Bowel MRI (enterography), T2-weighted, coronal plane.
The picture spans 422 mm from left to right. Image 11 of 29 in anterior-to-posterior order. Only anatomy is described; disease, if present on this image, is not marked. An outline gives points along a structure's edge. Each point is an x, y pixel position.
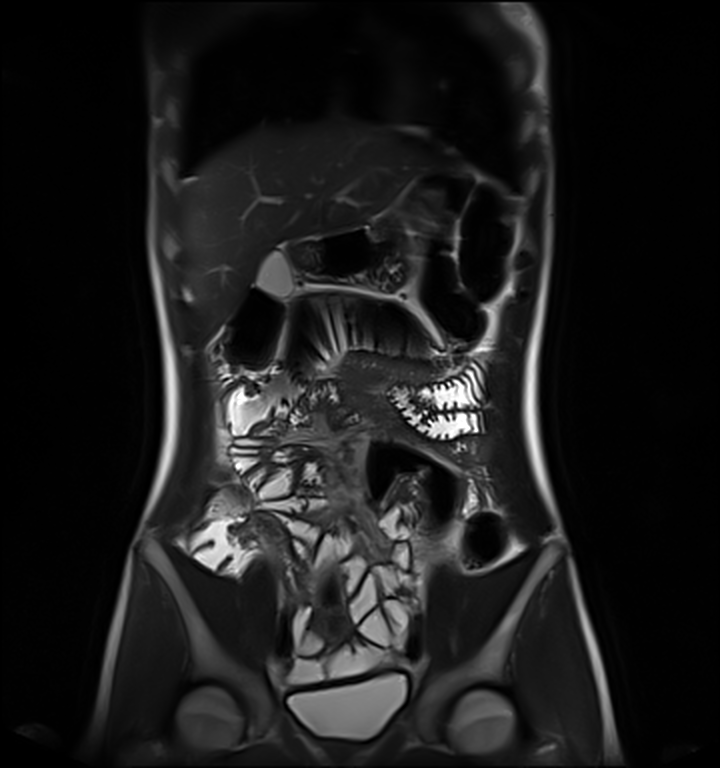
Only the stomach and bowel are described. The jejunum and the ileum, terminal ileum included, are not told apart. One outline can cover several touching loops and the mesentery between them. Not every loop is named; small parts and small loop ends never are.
The stomach is seen at outline 414,188 435,188 441,192 451,231 429,250 401,289 384,293 359,285 314,283 290,263 286,250 292,242 373,222 389,214.
The small intestine (jejunum and ileum) is seen at outline 450,350 465,350 468,356 479,358 487,372 483,459 491,470 493,505 476,511 465,521 458,517 462,472 440,457 429,443 412,441 361,417 336,429 323,413 316,413 309,427 292,429 281,440 311,444 321,452 327,464 325,493 331,513 357,530 357,547 370,562 383,562 388,557 390,542 376,525 376,504 382,500 386,503 396,474 403,472 417,478 425,496 419,531 411,536 413,567 421,580 417,590 419,609 409,622 403,649 396,651 385,665 361,677 288,685 284,678 290,663 294,596 284,585 278,561 278,554 287,552 288,546 282,541 260,553 258,540 240,533 254,509 254,500 232,471 228,444 253,434 272,418 285,420 290,406 318,372 329,366 323,375 331,376 338,360 348,352 381,356 376,360 425,360 431,364 438,356 447,358, minus the area inside outline 448,370 453,370 453,373 448,373 443,377 438,377 438,374 443,374 and outline 322,568 335,568 337,571 330,569 325,574 323,597 318,597 312,605 306,590 300,585 300,576.
The cecum lies at outline 208,522 239,524 237,531 242,536 257,540 261,551 239,577 214,573 190,557 186,549 188,532.
The ascending colon occupies outline 226,486 239,488 249,496 251,509 245,523 208,521 190,529 206,498.
Transverse colon: outline 450,172 467,172 475,180 473,197 465,204 461,221 457,218 451,239 457,246 461,289 489,316 479,343 471,349 450,349 447,357 438,355 431,363 425,359 388,359 365,351 346,351 317,372 289,404 285,419 270,417 249,435 230,437 222,423 212,346 246,292 261,288 281,300 286,308 298,296 312,292 357,292 397,300 425,322 416,297 416,282 430,250 450,235 452,224 439,189 414,187 404,196 416,182.
The descending colon lies at outline 480,184 493,186 513,206 513,247 505,258 507,277 499,295 483,307 464,293 458,273 462,218.
The sigmoid colon appears in 2 parts: outline 374,440 407,444 443,462 447,471 455,476 459,484 459,505 455,517 441,535 426,537 420,533 426,505 421,477 410,477 400,471 395,474 385,497 375,505 368,503 366,448; outline 476,512 495,512 505,522 509,547 495,563 481,569 466,569 460,557 460,540 464,522.